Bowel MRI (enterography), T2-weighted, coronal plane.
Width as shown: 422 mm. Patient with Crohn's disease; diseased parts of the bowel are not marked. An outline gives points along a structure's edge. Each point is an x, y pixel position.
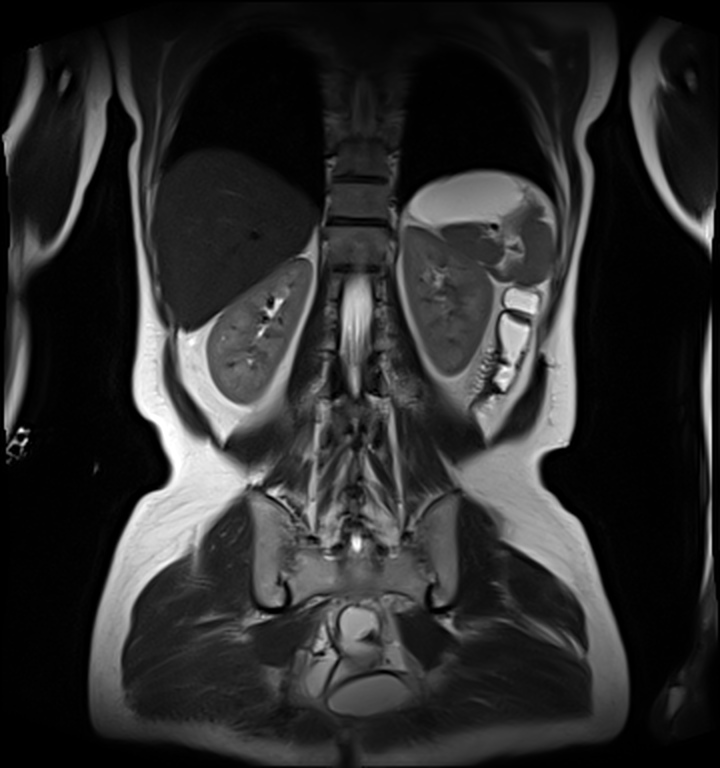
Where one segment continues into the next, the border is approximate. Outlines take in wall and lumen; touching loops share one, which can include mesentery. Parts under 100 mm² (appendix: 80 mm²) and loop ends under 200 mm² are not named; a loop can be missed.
The stomach occupies outline (478, 170) (515, 172) (525, 184) (525, 199) (493, 223) (450, 223) (437, 231) (414, 223) (406, 215) (406, 196) (418, 184).
The small intestine appears in 3 parts: outline (336, 604) (339, 611) (335, 614) (335, 625) (339, 629) (335, 632) (337, 655) (331, 679) (323, 693) (312, 695) (304, 679) (304, 650) (320, 618); outline (386, 640) (399, 642) (399, 655) (407, 664) (405, 675) (396, 677) (393, 669) (378, 667) (378, 662) (384, 655) (382, 644); outline (486, 344) (495, 348) (495, 373) (485, 387) (474, 393) (468, 387) (468, 372).
The descending colon is seen at outline (510, 286) (535, 288) (541, 292) (541, 301) (531, 316) (531, 335) (513, 385) (487, 410) (483, 419) (478, 419) (470, 413) (470, 404) (490, 385) (496, 373) (494, 328) (496, 316) (502, 311) (500, 294).
The sigmoid colon is seen at outline (344, 604) (369, 604) (373, 606) (381, 614) (381, 627) (379, 629) (338, 627) (336, 625) (336, 614).
The rectum occupies outline (340, 628) (379, 630) (383, 655) (375, 669) (393, 670) (398, 680) (407, 682) (411, 695) (403, 707) (373, 719) (346, 719) (328, 711) (324, 690) (338, 659) (336, 632).